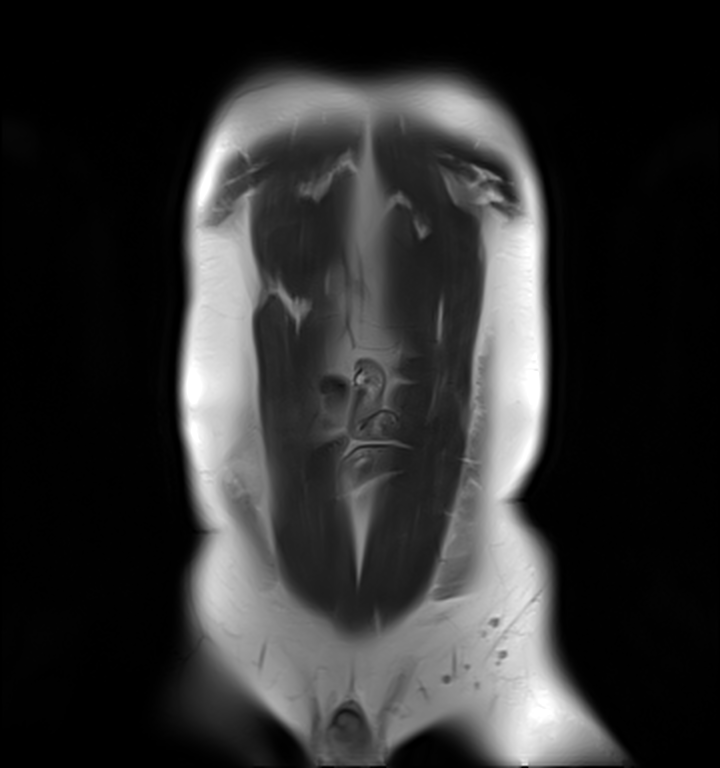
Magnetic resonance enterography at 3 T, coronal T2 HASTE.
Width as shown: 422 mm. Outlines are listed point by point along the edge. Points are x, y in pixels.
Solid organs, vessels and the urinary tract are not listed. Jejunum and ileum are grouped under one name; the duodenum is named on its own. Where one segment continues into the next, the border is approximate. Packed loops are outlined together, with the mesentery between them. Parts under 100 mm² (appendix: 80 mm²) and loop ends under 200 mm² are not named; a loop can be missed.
This slice shows the jejunum/ileum.
{"jejunum/ileum": "outline 372,410 393,412 401,422 401,431 397,437 379,440 380,444 397,450 393,465 377,473 362,473 346,463 344,454 362,444 378,443 373,439 360,439 352,433 354,420; outline 358,360 371,360 383,370 385,385 375,407 366,409 358,403 358,388 354,385 354,368"}